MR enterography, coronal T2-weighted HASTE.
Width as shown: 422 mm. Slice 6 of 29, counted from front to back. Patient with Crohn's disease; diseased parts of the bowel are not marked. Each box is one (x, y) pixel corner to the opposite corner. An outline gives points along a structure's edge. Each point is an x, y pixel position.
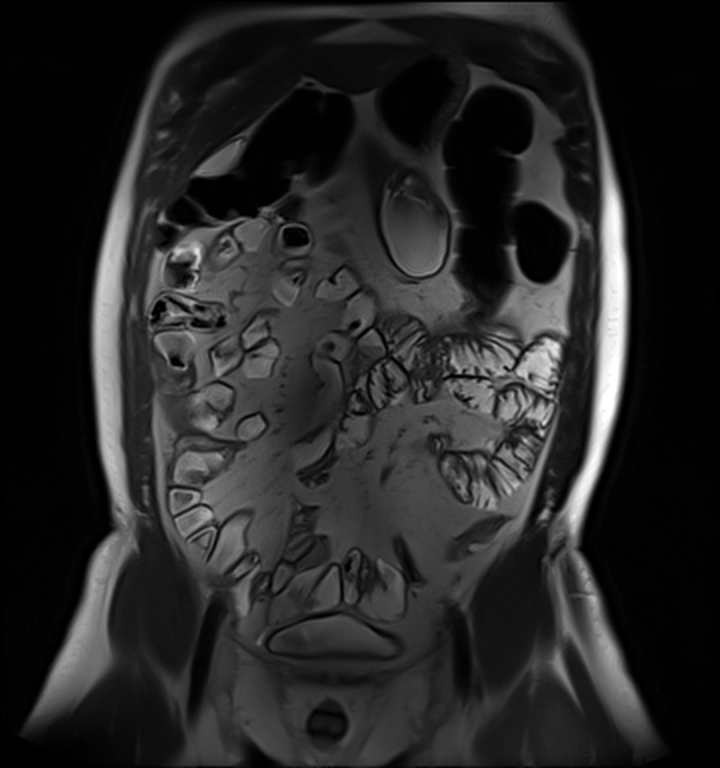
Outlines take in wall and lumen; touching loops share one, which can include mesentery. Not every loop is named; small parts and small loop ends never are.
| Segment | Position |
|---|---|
| stomach | outline 368,134 375,136 394,160 423,172 447,208 451,220 449,255 443,269 433,277 410,279 402,275 390,263 380,243 374,223 370,166 362,147; box (374, 50) to (469, 147) |
| small intestine (jejunum and ileum) | outline 294,194 303,200 299,219 309,228 313,240 309,254 313,273 327,276 342,264 355,268 363,285 375,292 382,312 413,314 436,334 463,334 470,329 470,316 476,310 495,310 491,321 517,328 526,342 546,330 559,332 565,338 559,407 547,443 529,479 493,511 460,503 440,475 436,458 422,449 422,440 430,432 447,432 458,450 487,450 504,437 506,428 499,419 474,411 447,393 440,393 427,403 414,403 407,397 394,399 371,416 371,433 363,443 333,456 323,483 308,487 296,477 292,463 294,444 306,433 318,403 318,392 324,385 322,374 310,365 310,352 332,323 330,308 307,287 291,307 280,307 271,320 271,333 281,348 273,373 261,381 246,379 237,371 225,378 235,388 233,415 263,412 269,425 261,437 240,443 227,469 203,486 205,503 213,508 218,520 240,508 249,508 253,519 247,530 247,543 270,556 279,554 284,547 294,502 311,506 315,510 315,531 327,536 334,558 348,548 359,548 372,558 385,558 399,566 407,584 407,601 401,615 389,621 368,619 355,609 284,613 279,605 274,605 268,611 263,603 256,603 247,615 236,613 226,584 188,551 166,509 164,464 174,432 154,397 154,374 142,357 136,335 138,326 144,323 140,310 150,289 152,256 158,248 173,250 183,246 192,234 209,240 240,220 267,218, excluding the area inside outline 264,248 277,256 277,263 265,280 269,303 246,309 248,296 245,293 234,293 229,303 200,299 196,295 204,274 221,272 240,256 and outline 330,416 337,418 337,421 335,423 328,423 328,418 |
| ascending colon | outline 188,188 221,223 198,227 183,245 164,249 158,243 158,216 169,210 174,202 179,204 |
| transverse colon | outline 304,88 335,92 353,104 355,127 335,171 315,187 294,179 283,197 255,217 222,221 194,195 188,187 190,182 245,168 243,163 236,164 256,124 274,106; outline 492,82 519,90 535,110 533,141 519,156 521,181 511,202 509,259 513,287 493,311 476,309 469,316 467,331 438,333 440,318 461,310 468,301 464,288 452,275 460,218 446,187 442,136 468,96 478,86 |
| descending colon | box (512, 200) to (571, 283) |
| sigmoid colon | outline 394,538 401,538 407,544 427,580 423,585 410,585 406,581 394,557; outline 490,514 507,514 511,521 483,549 450,561 448,548 452,540 |